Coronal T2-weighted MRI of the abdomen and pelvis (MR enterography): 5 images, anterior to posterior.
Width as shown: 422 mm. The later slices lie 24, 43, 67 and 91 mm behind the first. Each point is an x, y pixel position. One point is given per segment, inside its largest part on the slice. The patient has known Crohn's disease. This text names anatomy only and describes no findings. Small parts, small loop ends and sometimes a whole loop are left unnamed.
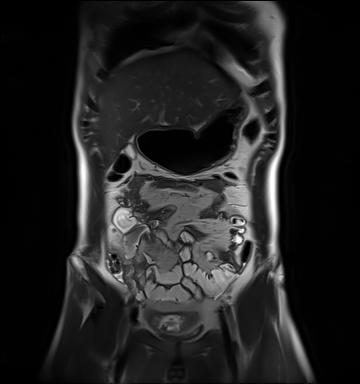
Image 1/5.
Stomach (179, 150), jejunum/ileum (122, 216), cecum (113, 263), transverse colon (217, 183), descending colon (246, 253), sigmoid colon (226, 256).
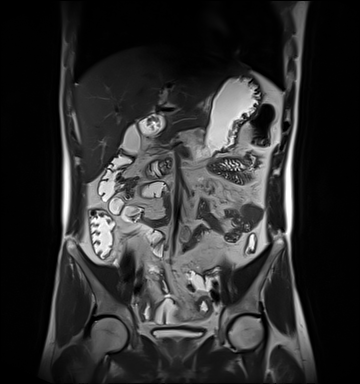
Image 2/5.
Stomach (237, 99), duodenum (157, 169), jejunum/ileum (112, 205), ascending colon (101, 225), transverse colon (129, 149), descending colon (251, 243), sigmoid colon (201, 228).
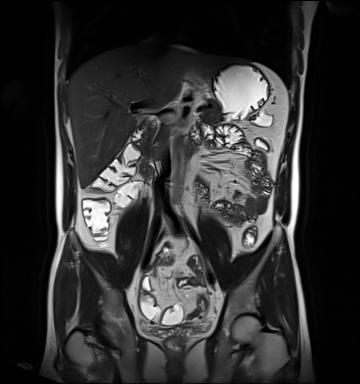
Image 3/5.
Stomach (241, 89), duodenum (152, 122), jejunum/ileum (231, 140), ascending colon (96, 211), transverse colon (130, 155), descending colon (249, 237), sigmoid colon (164, 257), rectum (176, 344).
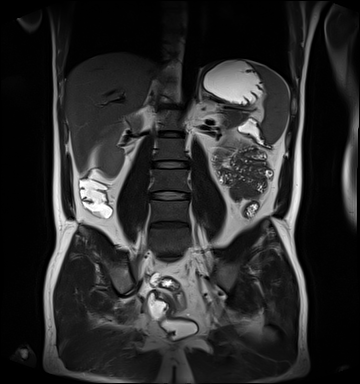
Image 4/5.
Stomach (235, 81), jejunum/ileum (225, 164), ascending colon (93, 187), descending colon (250, 128), sigmoid colon (167, 282), rectum (177, 328).
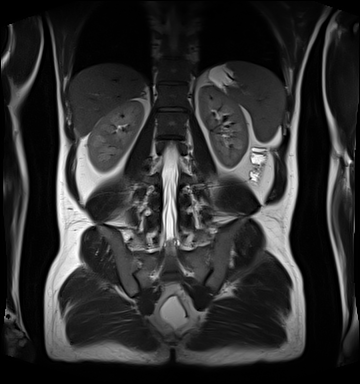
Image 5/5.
Stomach (222, 76), descending colon (258, 155), rectum (172, 312).
Course from stomach to rectum: stomach (images 1, 2, 3, 4 and 5); duodenum (images 2 and 3); jejunum/ileum (images 1, 2, 3 and 4); cecum (image 1); ascending colon (images 2, 3 and 4); transverse colon (images 1, 2 and 3); descending colon (images 1, 2, 3, 4 and 5); sigmoid colon (images 1, 2, 3 and 4); rectum (images 3, 4 and 5).